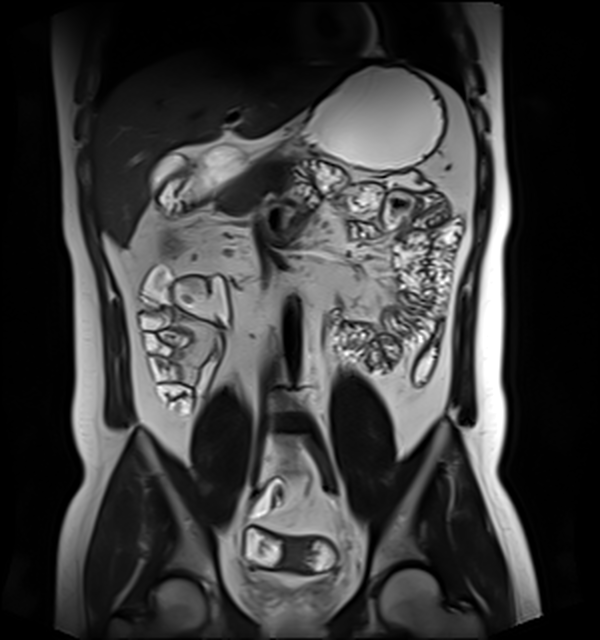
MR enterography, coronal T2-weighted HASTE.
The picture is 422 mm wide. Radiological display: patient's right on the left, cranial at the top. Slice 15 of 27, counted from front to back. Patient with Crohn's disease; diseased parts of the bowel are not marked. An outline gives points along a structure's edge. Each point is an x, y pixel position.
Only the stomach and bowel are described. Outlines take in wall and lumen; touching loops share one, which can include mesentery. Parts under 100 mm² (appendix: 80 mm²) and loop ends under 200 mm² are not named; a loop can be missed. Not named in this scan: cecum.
The slice passes through the stomach on both sides, the duodenum, the small bowel on both sides, the ascending colon on the right side, the transverse colon on the left side, the descending colon on the left side and the sigmoid colon on both sides.
Stomach, 2 separate parts: outline 218,144 239,148 247,162 245,171 222,187 205,205 181,217 166,217 154,201 162,180 168,174 197,162 208,148; outline 374,62 403,64 419,72 439,90 447,108 447,131 439,147 415,167 400,169 391,175 356,169 337,159 316,155 300,139 302,122 312,106 350,72.
Duodenum, 2 separate parts: outline 168,232 179,236 185,244 181,255 175,259 166,259 160,255 160,236; outline 300,160 313,160 313,185 319,196 319,205 307,217 300,215 296,198 292,195 290,172 292,166.
Small bowel, 3 separate parts: outline 154,264 165,264 171,270 173,281 169,286 169,299 182,310 205,320 175,322 176,326 187,328 195,336 193,343 179,346 185,355 175,360 183,370 187,395 195,400 195,413 191,417 180,417 156,401 156,382 148,375 144,363 142,326 134,312 138,308 144,309 138,301 138,292 144,276; outline 270,478 281,478 283,482 281,505 274,507 263,517 250,517 254,500 262,493; outline 314,160 327,160 341,166 352,182 377,180 388,190 431,192 437,186 447,196 451,211 463,218 465,229 453,260 443,327 425,343 406,347 397,365 385,375 370,375 363,365 344,363 324,339 322,328 326,314 341,306 341,315 346,320 369,322 376,330 382,329 380,312 396,303 398,293 396,272 390,261 390,246 396,232 371,241 348,241 346,220 350,212 327,199 320,201 314,185.
The ascending colon lies at outline 190,272 212,276 221,274 229,282 233,327 227,333 223,329 219,330 225,336 227,344 227,353 221,361 212,361 208,357 208,352 214,345 212,334 220,328 195,313 182,309 170,299 170,288 176,276.
The transverse colon occupies outline 412,168 421,170 435,187 431,191 388,189 378,181 380,176 391,176 400,170.
The descending colon is seen at outline 440,328 443,329 439,357 433,375 423,387 414,387 410,381 414,358.
The sigmoid colon lies at outline 248,524 290,536 325,536 335,544 339,561 333,569 315,575 250,567 240,553 242,530.